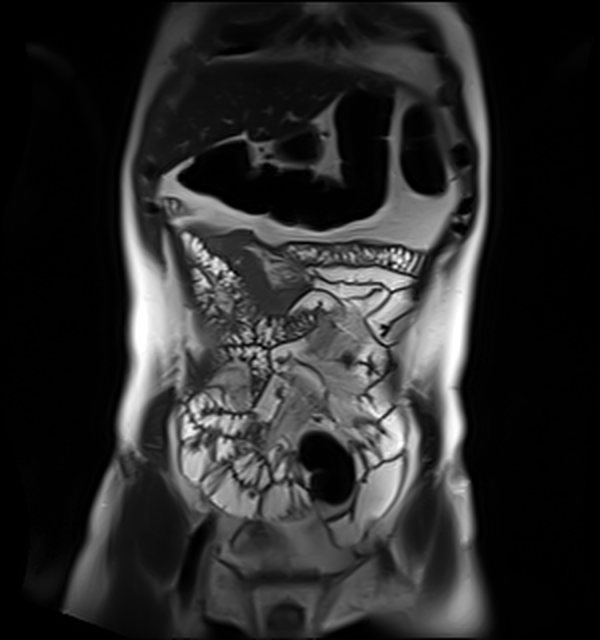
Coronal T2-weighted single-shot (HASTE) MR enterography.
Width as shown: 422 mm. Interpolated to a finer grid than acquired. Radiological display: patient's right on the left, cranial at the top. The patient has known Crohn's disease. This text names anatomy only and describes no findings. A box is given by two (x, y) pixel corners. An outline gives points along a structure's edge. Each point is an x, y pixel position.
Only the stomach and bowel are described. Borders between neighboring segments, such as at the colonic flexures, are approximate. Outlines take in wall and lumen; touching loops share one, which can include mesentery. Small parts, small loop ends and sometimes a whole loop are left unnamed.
Seen on this image: the stomach, the small bowel on both sides of the midline, the transverse colon on both sides of the midline, the descending colon to the left of the midline and the sigmoid colon.
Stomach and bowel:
- Stomach: box (274, 124)-(323, 163)
- Small bowel: outline (192, 222) (227, 228) (226, 234) (238, 228) (249, 228) (272, 248) (281, 248) (280, 244) (292, 240) (328, 244) (367, 240) (403, 244) (427, 254) (427, 265) (415, 284) (413, 317) (401, 341) (391, 348) (395, 401) (405, 410) (407, 420) (403, 451) (370, 469) (365, 481) (358, 483) (354, 460) (346, 447) (346, 434) (337, 427) (333, 431) (318, 429) (310, 421) (312, 404) (301, 381) (295, 382) (293, 391) (283, 400) (269, 426) (267, 441) (271, 444) (276, 438) (285, 436) (297, 450) (301, 467) (311, 474) (307, 495) (313, 505) (299, 519) (238, 519) (226, 515) (178, 469) (178, 408) (184, 388) (194, 381) (198, 362) (206, 349) (196, 331) (196, 314) (188, 279) (190, 262) (182, 253) (184, 246) (180, 241) (180, 232), minus the area inside outline (250, 244) (261, 244) (272, 254) (287, 256) (288, 260) (299, 264) (301, 269) (286, 277) (287, 283) (280, 283) (272, 289) (262, 269) (260, 256) (246, 247), outline (204, 272) (207, 272) (209, 277) (213, 278) (221, 286) (223, 295) (229, 298) (229, 301) (231, 302) (231, 311) (229, 313) (224, 313) (218, 309) (218, 300) (214, 295) (214, 284) (206, 277), outline (348, 312) (357, 312) (361, 316) (369, 339) (358, 343) (355, 351) (344, 351) (339, 356) (339, 363) (361, 386) (359, 393) (350, 393) (340, 399) (330, 395) (322, 376) (311, 365) (300, 361) (290, 346) (303, 340) (318, 325) (320, 314) (327, 316) (336, 328) (341, 328) and outline (234, 360) (239, 360) (247, 366) (249, 370) (249, 383) (247, 385) (228, 389) (223, 385) (210, 383) (214, 374) (224, 364)
- Transverse colon: outline (372, 76) (383, 76) (393, 84) (393, 113) (387, 136) (389, 193) (385, 205) (371, 217) (327, 231) (288, 227) (267, 215) (236, 211) (213, 197) (198, 195) (176, 181) (176, 174) (198, 152) (236, 138) (249, 144) (254, 166) (267, 162) (278, 168) (309, 168) (316, 174) (339, 178) (340, 156) (336, 147) (334, 108) (348, 90)
- Descending colon: box (398, 102)-(449, 197)
- Sigmoid colon: outline (310, 430) (323, 430) (335, 436) (351, 456) (355, 468) (354, 494) (366, 481) (370, 470) (402, 452) (407, 454) (403, 487) (391, 509) (367, 528) (365, 541) (349, 547) (336, 547) (320, 523) (322, 518) (343, 512) (350, 500) (328, 505) (310, 497) (308, 488) (312, 472) (298, 459) (298, 440)